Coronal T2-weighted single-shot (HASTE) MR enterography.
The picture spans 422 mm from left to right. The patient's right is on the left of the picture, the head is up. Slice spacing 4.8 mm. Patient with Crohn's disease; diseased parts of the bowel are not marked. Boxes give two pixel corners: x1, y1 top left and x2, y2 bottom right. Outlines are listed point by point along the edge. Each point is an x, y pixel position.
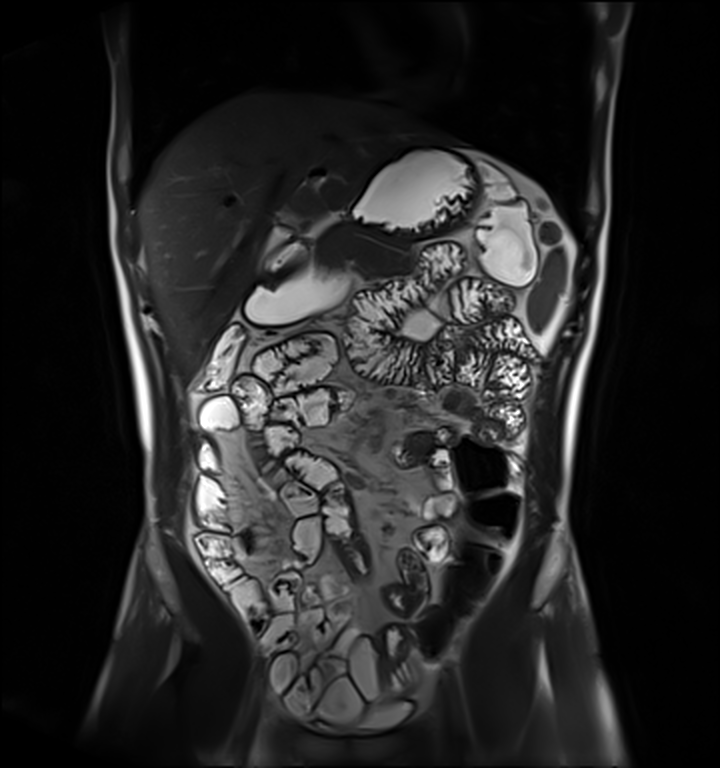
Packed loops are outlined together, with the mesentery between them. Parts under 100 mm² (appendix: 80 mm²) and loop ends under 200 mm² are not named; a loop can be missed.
The slice passes through the stomach on both sides of the midline, the duodenum on the patient's right, the small bowel on both sides of the midline, the transverse colon on both sides of the midline, the descending colon on the patient's left and the sigmoid colon on the patient's left.
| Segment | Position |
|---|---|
| stomach | box x1=240 y1=250 x2=355 y2=329; box x1=348 y1=146 x2=481 y2=241 |
| duodenum | outline 292,236 307,240 307,253 290,261 281,269 266,271 266,256 278,244 |
| small bowel | outline 438,240 455,240 465,248 468,274 513,290 517,298 513,313 539,352 541,361 523,402 525,429 511,446 523,458 523,473 517,481 510,481 506,452 499,445 470,435 470,424 442,407 441,393 416,397 401,385 376,385 356,375 345,357 339,360 325,383 351,388 355,401 351,409 336,415 327,425 317,429 304,427 301,445 337,464 351,492 357,527 371,552 371,571 367,577 354,581 332,544 326,541 321,555 303,572 303,577 315,582 327,576 337,590 335,601 347,608 351,623 364,634 373,636 390,622 409,624 417,646 411,652 417,681 403,701 372,707 361,721 347,727 300,719 270,689 266,677 268,660 250,628 206,573 192,543 198,531 192,519 196,410 204,398 227,392 238,376 249,372 252,356 258,350 304,330 329,330 339,336 350,313 350,300 358,290 409,276 418,265 420,250, not counting the area inside outline 434,298 445,316 441,331 427,343 416,343 402,337 400,324 404,316, outline 240,428 245,432 245,445 257,474 257,483 281,502 291,516 291,553 281,562 279,571 267,585 248,573 240,561 254,551 256,540 249,529 232,529 228,521 228,494 220,481 222,456 214,434 and outline 300,632 305,632 307,641 317,650 307,663 304,663 304,640; box x1=382 y1=582 x2=415 y2=617; outline 440,424 455,424 461,434 449,448 461,507 449,524 451,557 443,563 428,563 410,547 410,538 422,525 422,502 434,491 430,472 423,465 400,469 392,459 392,448 410,432 433,430 |
| transverse colon | outline 232,322 241,322 249,332 249,341 241,354 245,369 238,371 225,389 200,393 196,391 196,384 212,348 224,328; outline 434,298 439,315 445,318 441,331 427,343 416,343 402,337 400,326 406,314; outline 482,162 491,162 501,168 519,192 513,199 498,203 483,215 |
| descending colon | outline 464,434 505,452 507,489 521,498 521,519 515,537 503,548 503,567 487,595 459,620 443,655 437,661 426,661 410,622 428,600 438,599 442,568 452,559 458,530 466,527 464,498 456,483 450,451; box x1=474 y1=194 x2=539 y2=291 |
| sigmoid colon | outline 406,546 421,556 431,578 431,599 417,610 411,621 404,618 414,609 416,594 402,583 396,569 396,554 |